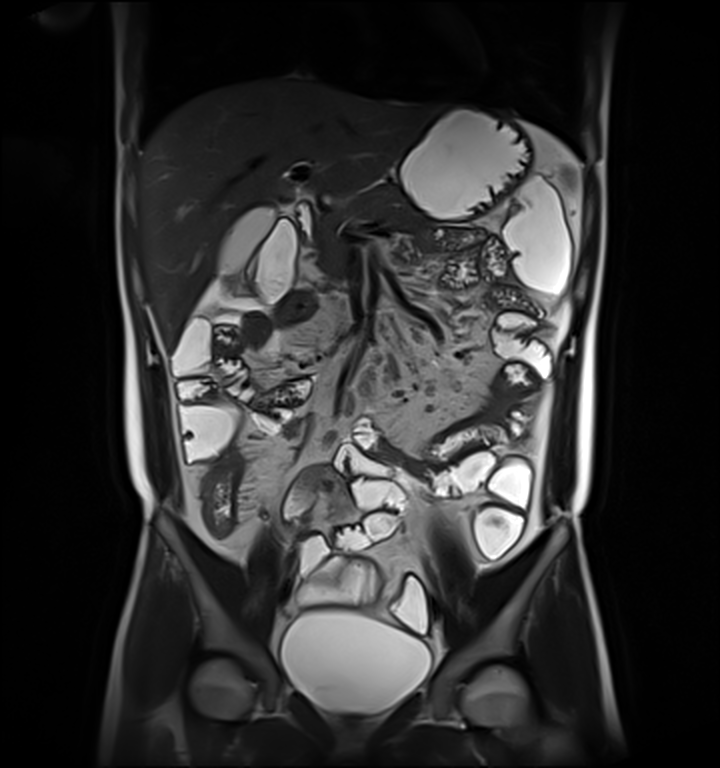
Magnetic resonance enterography at 3 T, coronal T2 HASTE.
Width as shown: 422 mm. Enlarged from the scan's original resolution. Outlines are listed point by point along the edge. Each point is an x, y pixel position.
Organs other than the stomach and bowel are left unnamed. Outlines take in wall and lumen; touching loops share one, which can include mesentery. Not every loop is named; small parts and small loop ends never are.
This slice shows the stomach to the left of the midline, the duodenum on both sides of the midline, the small intestine on both sides of the midline, the cecum to the right of the midline, the ascending colon to the right of the midline, the transverse colon to the right of the midline, the descending colon to the left of the midline and the sigmoid colon on both sides of the midline.
Bowel segments:
- Stomach: outline (458, 104) (481, 106) (517, 122) (533, 142) (535, 159) (515, 191) (487, 215) (469, 223) (436, 223) (406, 199) (398, 185) (396, 166) (426, 126) (440, 112)
- Duodenum: outline (300, 200) (307, 200) (313, 206) (315, 229) (311, 243) (300, 233) (300, 224) (294, 217) (294, 206); outline (402, 236) (411, 236) (421, 252) (421, 259) (415, 265) (398, 265) (392, 257) (392, 250)
- Small intestine: outline (298, 288) (307, 288) (317, 296) (317, 311) (307, 321) (279, 334) (279, 353) (245, 354) (251, 375) (262, 388) (271, 388) (292, 376) (313, 374) (313, 391) (299, 408) (300, 412) (311, 414) (311, 427) (301, 449) (294, 449) (281, 435) (260, 435) (248, 410) (227, 395) (204, 397) (212, 389) (209, 379) (182, 378) (208, 371) (212, 363) (212, 324) (225, 324) (235, 330) (248, 312) (269, 310) (290, 290); outline (232, 444) (241, 446) (247, 454) (245, 475) (237, 490) (237, 527) (229, 537) (216, 539) (202, 521) (200, 480) (208, 462); outline (436, 226) (481, 226) (497, 234) (507, 250) (513, 279) (551, 308) (547, 319) (553, 333) (547, 343) (553, 352) (553, 373) (543, 386) (531, 435) (501, 452) (477, 491) (461, 499) (412, 497) (403, 525) (393, 537) (359, 553) (332, 553) (313, 573) (300, 577) (294, 542) (302, 530) (288, 527) (280, 519) (280, 502) (300, 468) (329, 462) (338, 444) (350, 433) (354, 420) (362, 414) (371, 416) (398, 448) (417, 454) (436, 432) (490, 403) (490, 382) (502, 365) (502, 360) (492, 353) (488, 339) (494, 316) (482, 307) (483, 285) (459, 293) (440, 289) (436, 280) (442, 260) (428, 255) (420, 261) (422, 252) (416, 242) (419, 244), excluding the area inside outline (322, 496) (329, 498) (332, 512) (355, 512) (357, 517) (332, 525) (329, 533) (308, 529) (312, 510)
- Cecum: outline (232, 442) (235, 443) (228, 445) (221, 455) (216, 455) (205, 463) (186, 465) (182, 459) (180, 444) (215, 446)
- Ascending colon: outline (196, 316) (205, 318) (209, 324) (211, 363) (207, 371) (181, 379) (205, 378) (211, 389) (203, 396) (207, 399) (181, 401) (209, 402) (218, 396) (227, 396) (237, 402) (243, 408) (243, 425) (237, 439) (231, 443) (180, 443) (176, 417) (178, 398) (170, 373) (170, 356) (180, 332) (190, 318); outline (280, 216) (291, 218) (297, 226) (297, 281) (273, 307) (248, 311) (240, 319) (237, 309) (226, 306) (234, 296) (256, 291) (252, 268) (272, 222)
- Transverse colon: outline (266, 234) (251, 268) (251, 283) (255, 291) (238, 293) (225, 306) (226, 310) (237, 310) (241, 320) (239, 327) (232, 329) (225, 323) (210, 325) (201, 315) (192, 317) (204, 288) (214, 278) (239, 274)
- Descending colon: outline (526, 438) (533, 440) (529, 457) (535, 468) (527, 525) (521, 539) (503, 557) (488, 561) (478, 551) (470, 528) (478, 506) (492, 499) (486, 491) (488, 476); outline (542, 176) (559, 190) (573, 236) (573, 269) (567, 291) (557, 301) (536, 297) (516, 281) (510, 269) (510, 252) (500, 237) (500, 224) (512, 194)
- Sigmoid colon: outline (332, 554) (361, 554) (381, 566) (389, 579) (379, 596) (379, 605) (369, 611) (335, 605) (300, 609) (296, 605) (294, 592) (300, 580) (313, 574); outline (408, 570) (423, 580) (429, 594) (431, 631) (425, 637) (408, 631) (390, 615) (390, 604) (404, 581) (402, 574)